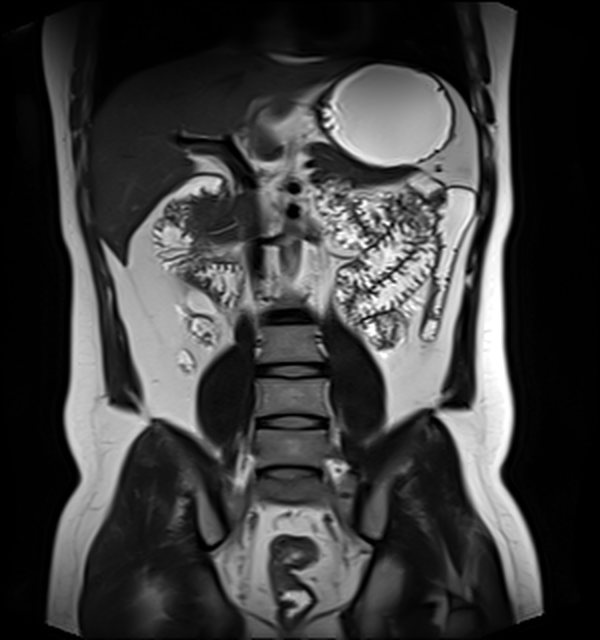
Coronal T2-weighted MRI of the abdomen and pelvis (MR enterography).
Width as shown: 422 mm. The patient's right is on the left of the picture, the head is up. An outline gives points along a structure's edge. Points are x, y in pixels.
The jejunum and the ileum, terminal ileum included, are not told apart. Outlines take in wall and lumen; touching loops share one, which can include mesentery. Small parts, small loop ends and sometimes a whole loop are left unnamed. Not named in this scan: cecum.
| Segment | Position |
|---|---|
| stomach | outline (368, 62) (413, 66) (433, 74) (445, 86) (455, 106) (455, 127) (453, 137) (443, 149) (419, 163) (376, 167) (344, 151) (318, 127) (316, 106) (320, 96) (338, 78) |
| duodenum | outline (196, 172) (219, 172) (227, 178) (229, 193) (196, 201) (191, 208) (189, 225) (208, 256) (235, 260) (243, 266) (245, 281) (241, 297) (231, 309) (216, 307) (201, 289) (181, 275) (166, 271) (152, 247) (154, 222) (162, 217) (170, 194) |
| small intestine | outline (178, 302) (183, 302) (196, 316) (207, 316) (213, 322) (219, 334) (219, 345) (213, 351) (194, 343) (188, 324) (180, 319) (174, 309); outline (324, 180) (347, 180) (362, 190) (399, 190) (409, 184) (431, 204) (437, 259) (425, 284) (427, 299) (425, 305) (409, 318) (405, 341) (387, 355) (382, 355) (361, 331) (348, 323) (344, 308) (334, 297) (336, 270) (353, 260) (358, 252) (336, 247) (332, 243) (332, 234) (322, 225) (322, 216) (314, 207) (312, 190) |
| ascending colon | outline (190, 288) (197, 288) (205, 294) (215, 306) (217, 319) (212, 321) (207, 315) (196, 315) (190, 309) (184, 295) |
| transverse colon | outline (412, 172) (423, 172) (432, 178) (439, 178) (445, 184) (435, 205) (408, 183) (408, 176) |
| descending colon | outline (450, 184) (473, 188) (477, 194) (477, 209) (457, 252) (437, 339) (433, 343) (422, 343) (418, 326) (428, 299) (432, 270) (438, 259) (432, 206) (440, 201) (444, 188) |
| sigmoid colon | outline (278, 534) (309, 536) (317, 544) (319, 555) (286, 555) (277, 549) (270, 549) (268, 546) (272, 538) |
| rectum | outline (270, 550) (277, 550) (286, 556) (317, 556) (315, 563) (303, 569) (291, 570) (317, 596) (317, 605) (291, 631) (282, 629) (276, 621) (276, 602) (268, 575) |